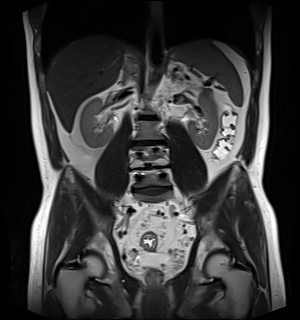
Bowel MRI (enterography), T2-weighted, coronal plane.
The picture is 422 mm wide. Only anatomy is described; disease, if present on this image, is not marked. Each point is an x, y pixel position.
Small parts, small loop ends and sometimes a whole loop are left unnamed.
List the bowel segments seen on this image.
This slice shows the descending colon to the left of the midline, the sigmoid colon and the rectum.
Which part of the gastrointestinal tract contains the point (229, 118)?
Descending colon.
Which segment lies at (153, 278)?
Rectum.
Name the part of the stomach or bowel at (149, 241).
Sigmoid colon.